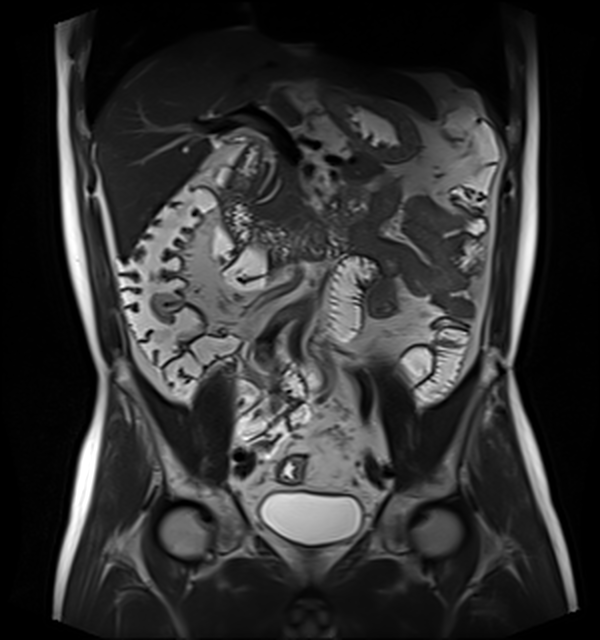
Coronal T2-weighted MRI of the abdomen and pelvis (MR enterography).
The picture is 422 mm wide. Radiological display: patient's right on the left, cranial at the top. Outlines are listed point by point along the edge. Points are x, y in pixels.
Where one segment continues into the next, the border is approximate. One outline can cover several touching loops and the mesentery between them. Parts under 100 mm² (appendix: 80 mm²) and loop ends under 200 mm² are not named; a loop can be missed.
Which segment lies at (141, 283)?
Ascending colon.
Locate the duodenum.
Outline 250,142 257,142 261,148 261,165 257,175 251,178 243,199 262,226 281,226 290,232 303,232 320,217 324,202 342,188 359,188 369,194 365,202 367,213 347,230 345,253 335,259 286,263 276,248 265,241 238,243 224,227 220,194 236,158.
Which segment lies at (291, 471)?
Sigmoid colon.
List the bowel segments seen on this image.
The slice passes through the stomach, the duodenum on both sides of the midline, the jejunum/ileum on both sides of the midline, the cecum on the patient's right, the ascending colon on the patient's right, the descending colon on the patient's left and the sigmoid colon.